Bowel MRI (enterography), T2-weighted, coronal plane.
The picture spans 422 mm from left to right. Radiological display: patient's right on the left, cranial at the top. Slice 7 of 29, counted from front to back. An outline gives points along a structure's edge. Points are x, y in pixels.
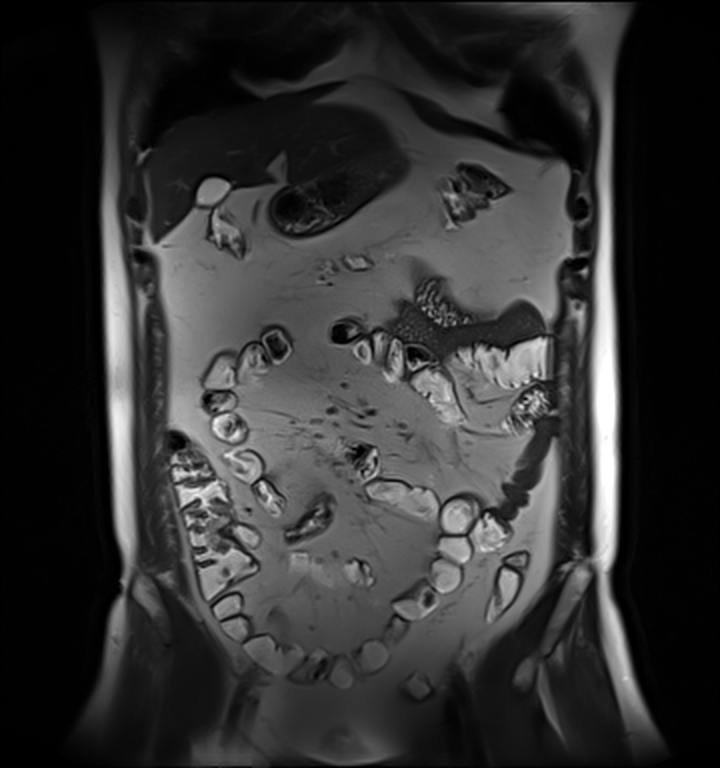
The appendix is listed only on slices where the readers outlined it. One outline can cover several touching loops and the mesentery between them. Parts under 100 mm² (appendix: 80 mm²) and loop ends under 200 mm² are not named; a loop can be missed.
Seen on this image: the stomach, the small intestine on both sides of the midline, the cecum on the patient's right, the ascending colon on the patient's right, the transverse colon on both sides of the midline, the descending colon on the patient's left and the sigmoid colon on the patient's left.
The stomach occupies outline (394, 150) (409, 160) (407, 175) (343, 223) (303, 239) (284, 237) (270, 225) (266, 206) (282, 186) (350, 164) (373, 164).
The small intestine lies in 5 separate regions: outline (268, 324) (279, 324) (289, 332) (293, 353) (265, 375) (242, 381) (235, 393) (239, 398) (237, 411) (249, 426) (249, 437) (243, 445) (263, 456) (265, 471) (285, 496) (285, 509) (279, 517) (268, 515) (252, 490) (234, 477) (222, 459) (226, 444) (210, 433) (208, 416) (200, 407) (200, 376) (210, 358) (220, 350) (239, 350) (246, 342) (255, 340); outline (414, 260) (443, 276) (453, 299) (468, 310) (499, 314) (514, 300) (529, 300) (541, 312) (555, 338) (561, 427) (549, 444) (541, 479) (529, 492) (529, 503) (513, 520) (511, 539) (499, 551) (476, 553) (465, 564) (461, 585) (442, 595) (435, 611) (427, 617) (409, 624) (381, 671) (358, 679) (347, 691) (338, 691) (327, 683) (292, 683) (254, 665) (242, 648) (222, 633) (208, 604) (228, 588) (239, 590) (243, 594) (243, 611) (251, 618) (256, 632) (271, 634) (280, 644) (299, 644) (306, 650) (323, 648) (332, 654) (351, 656) (364, 640) (382, 633) (392, 613) (390, 602) (426, 577) (440, 533) (435, 521) (420, 521) (387, 505) (368, 501) (352, 464) (342, 455) (342, 448) (360, 442) (373, 444) (379, 450) (384, 478) (427, 486) (440, 500) (458, 492) (473, 492) (488, 506) (495, 506) (502, 499) (502, 482) (514, 473) (516, 462) (532, 437) (529, 431) (515, 435) (500, 431) (500, 422) (518, 392) (498, 387) (479, 371) (451, 372) (463, 419) (459, 423) (444, 423) (407, 383) (384, 381) (375, 363) (360, 363) (350, 353) (349, 345) (338, 345) (330, 339) (330, 328) (342, 318) (357, 318) (366, 330) (385, 326) (395, 318) (396, 302) (412, 297) (410, 264); outline (238, 522) (251, 524) (261, 534) (261, 543) (253, 555) (242, 551) (220, 533) (220, 528); outline (324, 492) (335, 500) (333, 521) (319, 535) (306, 539) (301, 547) (329, 570) (333, 580) (329, 585) (308, 581) (290, 567) (290, 548) (282, 537) (284, 528) (295, 524) (308, 511) (314, 498); outline (350, 558) (365, 560) (371, 566) (375, 578) (371, 587) (350, 585) (340, 575) (340, 566).
The cecum lies at outline (198, 520) (221, 522) (219, 533) (259, 564) (257, 573) (228, 587) (209, 603) (202, 601) (198, 593) (186, 539) (186, 528).
The ascending colon lies at outline (166, 430) (181, 430) (207, 456) (229, 498) (227, 521) (198, 519) (189, 527) (184, 525) (164, 451).
Transverse colon, 3 separate parts: outline (214, 208) (229, 210) (241, 226) (249, 246) (249, 253) (243, 259) (236, 259) (206, 241) (206, 220); outline (342, 254) (365, 254) (373, 260) (373, 265) (365, 271) (342, 267) (329, 275) (318, 271) (324, 260); outline (458, 162) (485, 166) (507, 182) (513, 191) (494, 199) (487, 209) (478, 211) (473, 219) (464, 221) (457, 229) (446, 231) (442, 227) (444, 204) (438, 182) (449, 176).
Descending colon: outline (516, 550) (527, 550) (531, 554) (523, 587) (515, 603) (495, 623) (488, 625) (484, 621) (484, 610) (492, 586) (496, 585) (494, 574) (502, 558).
The sigmoid colon occupies outline (414, 670) (425, 674) (433, 690) (423, 701) (410, 701) (400, 691).